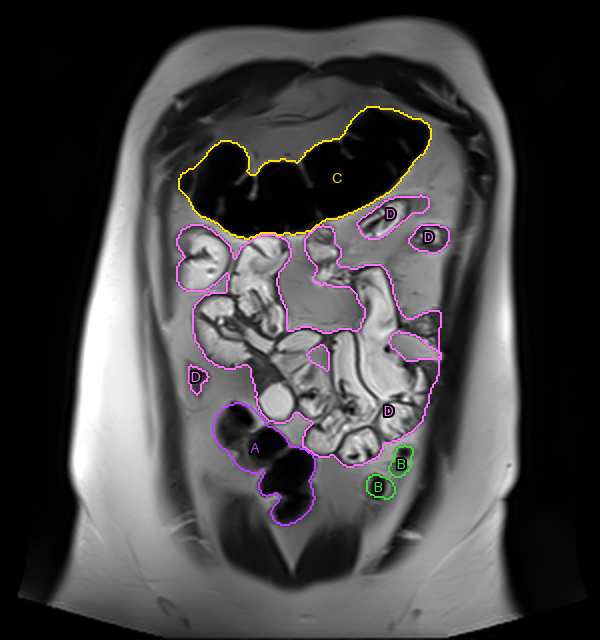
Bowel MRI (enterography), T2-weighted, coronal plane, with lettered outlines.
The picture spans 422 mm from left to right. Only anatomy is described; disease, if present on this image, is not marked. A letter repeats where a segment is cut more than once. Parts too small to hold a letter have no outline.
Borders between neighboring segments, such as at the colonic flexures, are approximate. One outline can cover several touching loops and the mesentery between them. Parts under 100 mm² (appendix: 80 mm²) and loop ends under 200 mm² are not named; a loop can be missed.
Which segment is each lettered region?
A: sigmoid colon
B: descending colon
C: transverse colon
D: small intestine